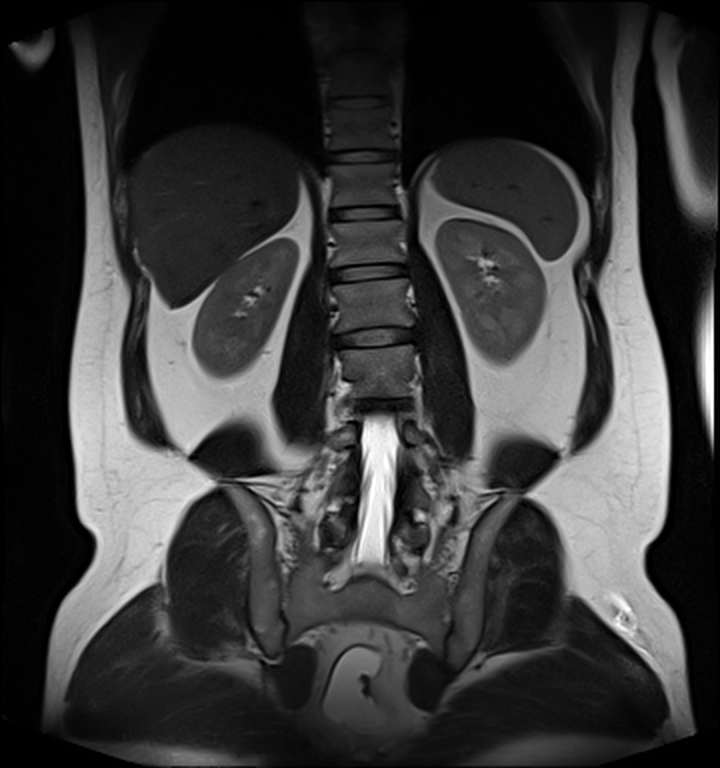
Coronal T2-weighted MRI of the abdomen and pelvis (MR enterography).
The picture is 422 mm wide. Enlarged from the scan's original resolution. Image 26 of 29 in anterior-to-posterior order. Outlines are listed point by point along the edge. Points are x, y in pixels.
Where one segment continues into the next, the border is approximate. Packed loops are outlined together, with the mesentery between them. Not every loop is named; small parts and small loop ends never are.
This slice shows the rectum.
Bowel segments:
- Rectum: outline 352,644 375,646 383,656 381,671 371,680 371,693 383,708 385,721 371,731 336,725 320,711 328,672 336,656